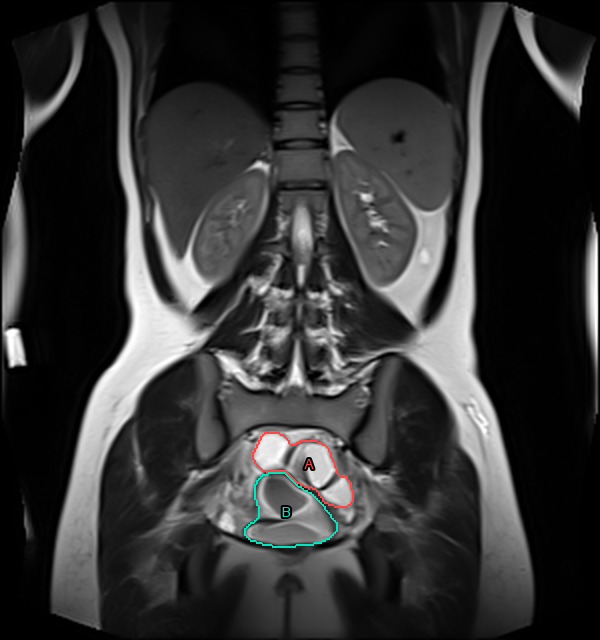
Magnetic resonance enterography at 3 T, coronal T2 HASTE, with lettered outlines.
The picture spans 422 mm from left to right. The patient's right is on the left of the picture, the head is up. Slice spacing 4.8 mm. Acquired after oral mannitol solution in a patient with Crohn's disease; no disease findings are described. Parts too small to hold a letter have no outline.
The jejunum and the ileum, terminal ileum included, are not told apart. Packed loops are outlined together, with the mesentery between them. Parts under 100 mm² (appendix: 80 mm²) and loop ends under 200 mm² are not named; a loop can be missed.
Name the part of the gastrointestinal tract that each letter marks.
A: sigmoid colon
B: rectum